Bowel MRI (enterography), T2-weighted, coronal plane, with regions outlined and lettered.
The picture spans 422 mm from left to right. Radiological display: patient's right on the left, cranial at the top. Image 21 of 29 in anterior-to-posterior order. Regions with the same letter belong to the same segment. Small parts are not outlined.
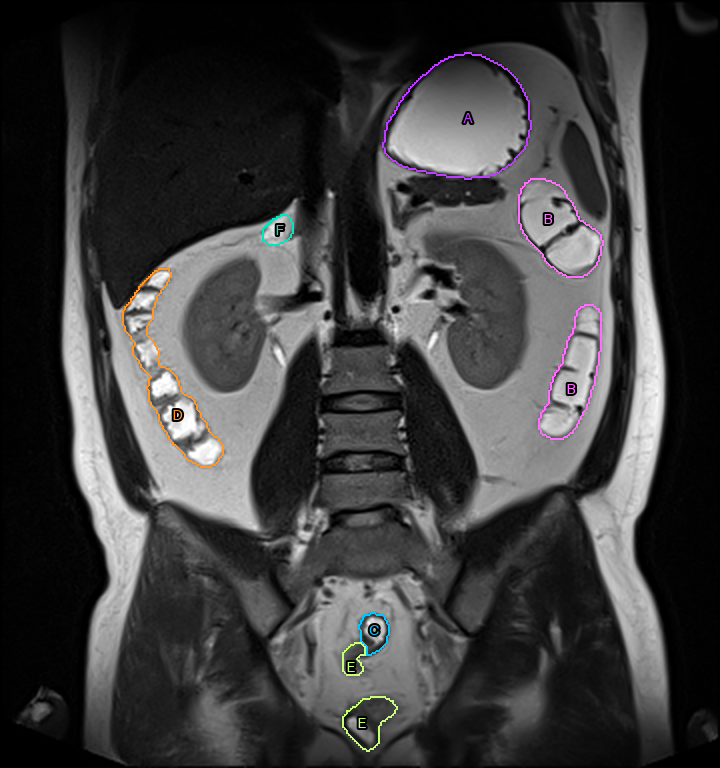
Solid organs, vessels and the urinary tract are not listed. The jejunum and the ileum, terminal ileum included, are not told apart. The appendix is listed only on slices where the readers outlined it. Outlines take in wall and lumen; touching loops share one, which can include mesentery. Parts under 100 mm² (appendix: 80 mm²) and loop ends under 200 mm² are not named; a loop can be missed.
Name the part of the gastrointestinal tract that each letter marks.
A: stomach
B: descending colon
C: sigmoid colon
D: ascending colon
E: rectum
F: duodenum